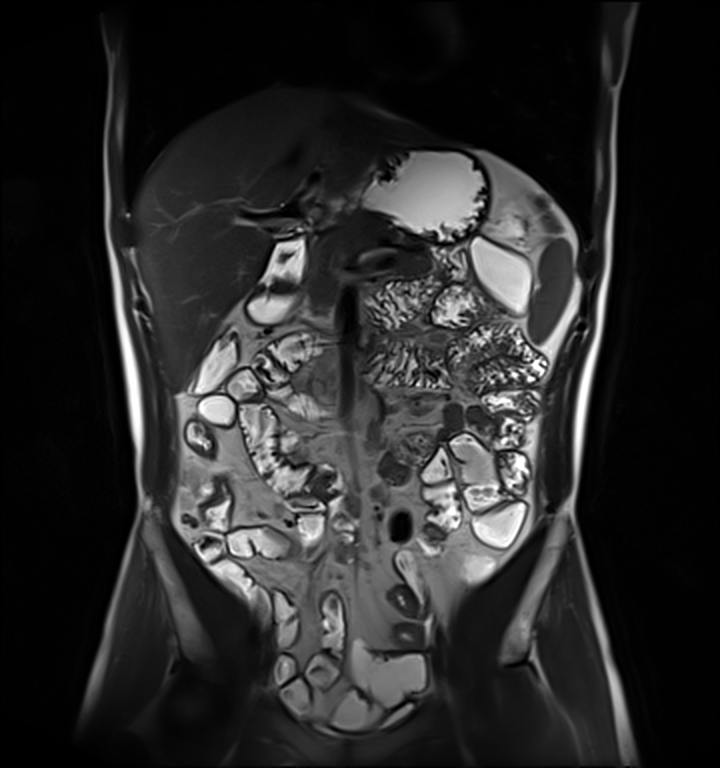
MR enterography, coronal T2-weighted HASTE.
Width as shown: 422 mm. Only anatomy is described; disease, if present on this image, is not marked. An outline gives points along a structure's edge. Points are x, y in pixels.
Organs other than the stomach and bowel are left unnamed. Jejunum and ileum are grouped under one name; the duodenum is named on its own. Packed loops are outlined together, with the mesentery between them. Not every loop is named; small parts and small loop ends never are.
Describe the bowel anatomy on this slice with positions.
This slice shows the stomach on both sides of the midline, the duodenum, the small bowel on both sides of the midline, the transverse colon to the right of the midline, the descending colon to the left of the midline and the sigmoid colon to the left of the midline.
The stomach lies in 2 separate regions: outline (260, 274) (268, 282) (301, 282) (301, 305) (287, 323) (258, 327) (246, 319) (244, 302) (254, 291); outline (426, 146) (467, 150) (483, 162) (491, 178) (493, 199) (487, 221) (475, 235) (455, 245) (428, 243) (396, 229) (385, 217) (358, 207) (362, 188) (384, 156).
Duodenum, 2 separate parts: outline (298, 232) (309, 236) (309, 259) (303, 281) (264, 279) (262, 270) (270, 246) (278, 238); outline (302, 368) (329, 372) (335, 380) (335, 397) (324, 399) (296, 387) (294, 378).
Small bowel, 4 separate parts: outline (294, 330) (309, 330) (323, 342) (323, 353) (293, 378) (296, 388) (317, 398) (323, 413) (317, 419) (302, 419) (280, 409) (279, 417) (299, 434) (301, 451) (310, 462) (329, 462) (345, 478) (347, 493) (359, 508) (355, 561) (340, 563) (336, 559) (336, 538) (328, 531) (321, 540) (321, 557) (315, 563) (301, 557) (272, 561) (259, 555) (239, 563) (256, 582) (283, 590) (297, 606) (301, 631) (289, 653) (300, 668) (320, 649) (318, 604) (326, 590) (335, 590) (345, 604) (348, 644) (361, 638) (372, 650) (393, 650) (398, 646) (392, 639) (392, 628) (398, 622) (415, 620) (423, 626) (425, 643) (421, 649) (429, 664) (427, 687) (365, 731) (334, 731) (315, 721) (298, 719) (282, 705) (272, 683) (278, 648) (270, 616) (248, 605) (233, 589) (218, 581) (192, 549) (194, 540) (208, 533) (198, 513) (196, 488) (214, 474) (229, 478) (234, 528) (265, 524) (290, 531) (290, 512) (282, 498) (254, 471) (237, 427) (215, 430) (215, 459) (196, 455) (184, 443) (182, 430) (200, 398) (215, 394) (232, 372) (247, 366) (270, 340); outline (432, 246) (465, 248) (469, 273) (479, 291) (523, 330) (534, 348) (545, 354) (549, 371) (541, 384) (539, 411) (525, 432) (523, 451) (531, 464) (525, 493) (514, 495) (504, 487) (498, 456) (475, 433) (454, 433) (445, 447) (455, 468) (463, 521) (447, 536) (439, 555) (426, 557) (416, 545) (428, 509) (420, 497) (416, 470) (403, 485) (390, 485) (380, 477) (378, 462) (412, 432) (435, 434) (442, 427) (442, 410) (448, 402) (467, 406) (476, 398) (462, 387) (459, 377) (447, 393) (436, 393) (403, 385) (376, 387) (368, 381) (366, 370) (384, 337) (372, 321) (370, 300) (374, 294) (376, 298) (389, 294) (400, 280) (421, 278) (431, 272), minus the area inside outline (416, 320) (419, 320) (432, 332) (441, 332) (435, 334) (435, 343) (426, 345) (425, 343) (418, 343) (413, 337) (392, 337) (390, 335) (394, 332) (399, 332) (402, 328); outline (402, 582) (415, 598) (415, 613) (411, 617) (400, 613) (386, 599) (388, 590); outline (394, 508) (407, 508) (415, 520) (413, 537) (407, 543) (388, 541) (388, 516).
The transverse colon occupies outline (228, 326) (235, 326) (239, 334) (239, 361) (217, 389) (194, 395) (190, 388) (200, 362) (212, 342).
The descending colon appears in 3 parts: outline (458, 432) (475, 434) (495, 454) (505, 493) (525, 500) (529, 506) (519, 537) (505, 551) (482, 545) (470, 531) (470, 516) (460, 495) (454, 460) (446, 447); outline (472, 554) (495, 560) (493, 573) (485, 581) (472, 583) (464, 575) (464, 560); outline (504, 208) (513, 208) (529, 226) (533, 291) (525, 315) (519, 317) (508, 315) (482, 293) (474, 281) (468, 253) (472, 236).
The sigmoid colon is seen at outline (400, 548) (411, 550) (419, 577) (431, 600) (429, 615) (417, 621) (410, 619) (416, 613) (414, 592) (392, 569) (392, 558).